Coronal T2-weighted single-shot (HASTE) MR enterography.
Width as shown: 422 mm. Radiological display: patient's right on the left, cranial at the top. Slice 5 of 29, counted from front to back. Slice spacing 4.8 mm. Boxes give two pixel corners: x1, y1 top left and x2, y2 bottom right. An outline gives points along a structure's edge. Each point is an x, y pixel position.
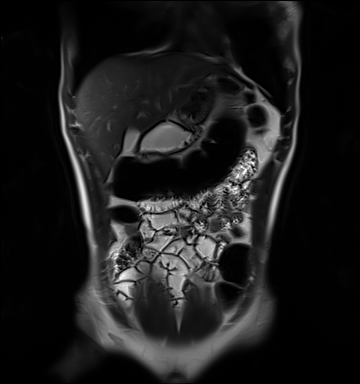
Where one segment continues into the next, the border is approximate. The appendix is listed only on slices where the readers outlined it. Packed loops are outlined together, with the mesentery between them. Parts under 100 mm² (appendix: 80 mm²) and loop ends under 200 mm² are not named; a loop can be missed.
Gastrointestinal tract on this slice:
- Stomach: outline 200,84 213,92 214,102 206,120 200,125 197,139 183,151 165,156 156,154 143,155 136,152 136,143 140,135 148,128 163,119 179,120 177,110
- Small intestine: outline 248,146 252,146 256,150 257,169 251,178 249,201 243,212 242,221 237,225 233,225 230,229 222,229 216,232 207,229 204,232 206,235 212,237 222,234 229,240 228,245 222,250 217,259 218,276 212,281 205,281 195,273 190,273 187,277 197,287 198,293 195,297 186,299 180,308 174,308 168,294 159,288 149,277 146,277 141,282 130,306 126,307 118,302 112,290 112,262 110,255 124,245 130,238 130,235 126,232 124,224 112,219 110,209 117,205 127,205 136,208 139,202 154,197 188,197 199,192 211,190 229,176, minus the area inside outline 214,215 216,215 213,218 212,218 210,220 209,220 209,218 210,217 211,217 212,216 213,216 and outline 134,217 136,217 137,220 135,222 131,222 131,219
- Transverse colon: outline 222,78 230,79 246,91 251,91 255,94 255,101 246,104 241,115 241,118 246,125 244,148 223,180 213,187 197,191 187,196 155,195 139,201 131,201 114,195 110,184 113,178 114,167 121,157 133,156 143,161 169,156 181,158 190,151 200,147 201,141 206,136 209,126 224,106 223,97 217,90 218,83
- Descending colon: box x1=215 y1=243 x2=250 y2=308; box x1=247 y1=105 x2=267 y2=133